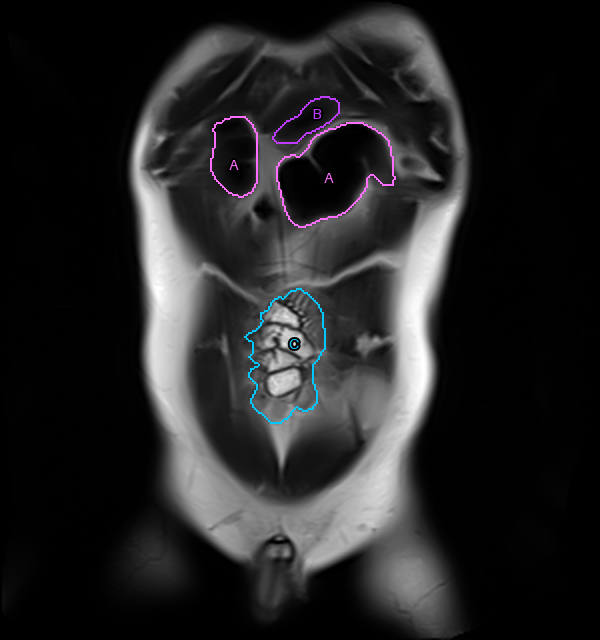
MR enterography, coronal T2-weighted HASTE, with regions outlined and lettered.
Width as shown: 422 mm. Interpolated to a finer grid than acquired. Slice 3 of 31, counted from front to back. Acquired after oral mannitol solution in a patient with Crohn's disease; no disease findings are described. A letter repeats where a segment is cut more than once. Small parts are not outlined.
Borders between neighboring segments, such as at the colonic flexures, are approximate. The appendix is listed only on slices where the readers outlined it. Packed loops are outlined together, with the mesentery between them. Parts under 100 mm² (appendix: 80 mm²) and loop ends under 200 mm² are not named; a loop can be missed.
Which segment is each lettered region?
A: transverse colon
B: stomach
C: jejunum/ileum